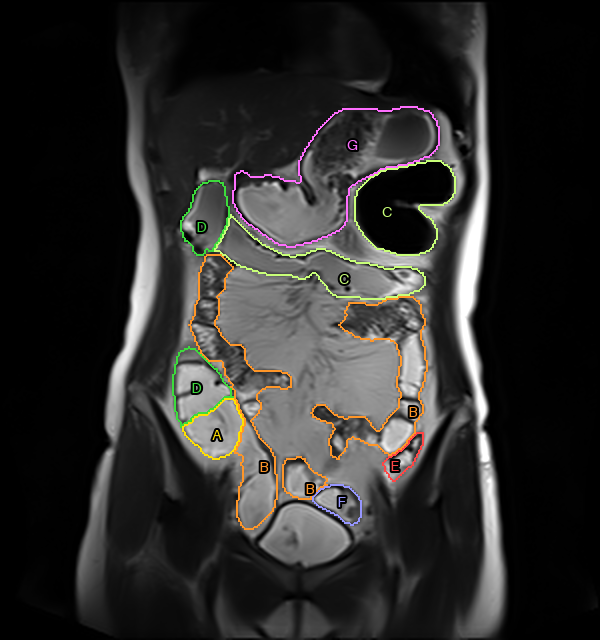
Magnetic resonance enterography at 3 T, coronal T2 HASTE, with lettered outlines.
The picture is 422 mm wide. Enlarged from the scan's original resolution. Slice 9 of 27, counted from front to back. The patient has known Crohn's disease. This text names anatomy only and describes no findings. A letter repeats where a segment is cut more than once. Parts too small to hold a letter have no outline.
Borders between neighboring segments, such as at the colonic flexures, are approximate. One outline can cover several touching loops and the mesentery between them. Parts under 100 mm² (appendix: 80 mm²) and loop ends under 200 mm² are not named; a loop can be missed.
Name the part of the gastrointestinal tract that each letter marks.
A: cecum
B: small intestine
C: transverse colon
D: ascending colon
E: descending colon
F: sigmoid colon
G: stomach